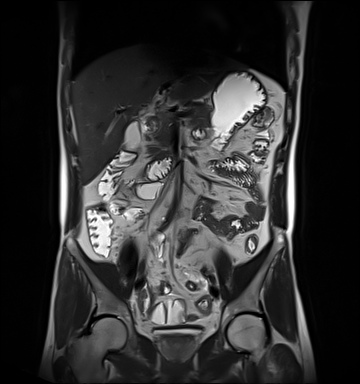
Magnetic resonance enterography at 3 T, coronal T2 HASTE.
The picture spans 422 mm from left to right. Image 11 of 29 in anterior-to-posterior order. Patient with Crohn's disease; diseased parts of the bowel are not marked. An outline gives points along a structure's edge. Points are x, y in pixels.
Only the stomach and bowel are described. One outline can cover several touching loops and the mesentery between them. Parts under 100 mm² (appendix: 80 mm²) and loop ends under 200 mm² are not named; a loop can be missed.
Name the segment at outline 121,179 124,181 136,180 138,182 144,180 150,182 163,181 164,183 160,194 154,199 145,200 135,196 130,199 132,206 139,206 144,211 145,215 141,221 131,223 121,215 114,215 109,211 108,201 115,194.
Small intestine (jejunum and ileum).
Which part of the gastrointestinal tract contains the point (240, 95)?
Stomach.
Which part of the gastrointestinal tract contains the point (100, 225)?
Ascending colon.
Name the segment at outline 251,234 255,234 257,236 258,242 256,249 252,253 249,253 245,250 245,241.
Descending colon.
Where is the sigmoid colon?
Outline 189,228 195,228 198,231 192,237 190,244 185,251 179,257 177,257 176,253 180,244 180,233.
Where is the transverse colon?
Outline 135,120 139,123 137,128 141,136 137,146 138,156 132,164 123,170 114,194 106,201 97,192 98,181 108,163 124,145 124,132 129,123; outline 265,106 271,108 274,112 274,120 267,128 271,137 268,146 269,153 263,165 259,166 252,162 247,153 253,149 252,143 257,131 251,124 252,118.
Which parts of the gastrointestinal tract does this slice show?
This slice shows the stomach on both sides of the midline, the duodenum on both sides of the midline, the small intestine (jejunum and ileum) on both sides of the midline, the ascending colon to the right of the midline, the transverse colon on both sides of the midline, the descending colon to the left of the midline and the sigmoid colon.